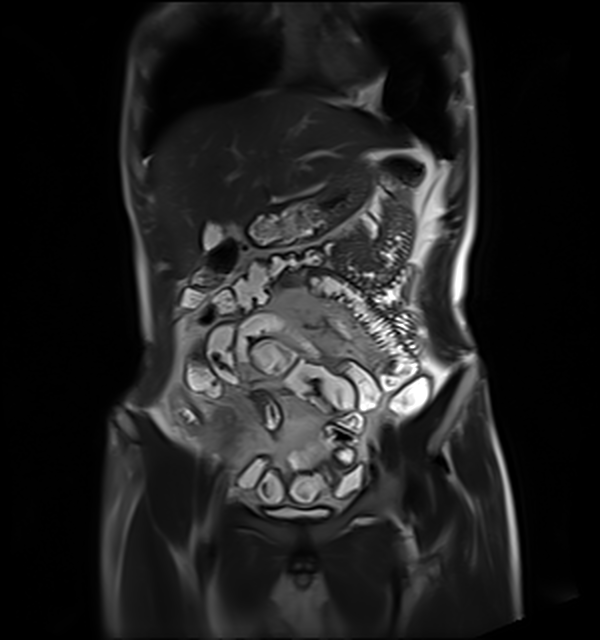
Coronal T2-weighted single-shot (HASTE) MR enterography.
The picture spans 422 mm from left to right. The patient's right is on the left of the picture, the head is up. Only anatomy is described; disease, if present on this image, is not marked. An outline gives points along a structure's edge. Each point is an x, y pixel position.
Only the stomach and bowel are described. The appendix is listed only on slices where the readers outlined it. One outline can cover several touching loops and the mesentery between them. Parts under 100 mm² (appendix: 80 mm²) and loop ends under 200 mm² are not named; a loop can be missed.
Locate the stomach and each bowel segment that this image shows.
The stomach lies at outline 348,166 361,166 371,172 373,189 367,201 343,223 305,243 267,249 250,245 244,235 244,226 256,212 270,204 315,194 320,186 333,182 338,172.
The small bowel appears in 3 parts: outline 178,394 193,404 203,416 203,423 193,431 178,419 172,409 172,400; outline 402,192 411,194 417,222 413,251 409,256 417,270 411,282 409,307 417,312 421,324 423,349 419,356 419,371 395,391 386,393 379,405 365,414 365,429 355,446 355,463 337,478 329,491 309,505 286,503 268,507 256,497 253,489 240,489 236,485 238,472 256,454 269,454 273,465 282,470 286,467 286,456 292,450 307,450 314,462 327,458 330,448 324,443 322,426 330,416 286,391 279,377 264,375 249,363 237,364 239,385 226,385 219,399 208,399 186,387 182,379 186,356 214,324 222,320 241,320 256,310 265,310 283,320 283,329 275,337 284,346 303,352 304,344 309,342 319,350 319,361 328,368 333,368 340,358 353,358 369,366 376,359 376,346 347,309 331,299 312,295 305,287 278,289 276,282 284,272 329,266 338,238 342,236 377,240 382,233 388,204; outline 256,388 267,390 283,410 283,425 275,439 264,429 260,412 248,397.
The transverse colon lies in 2 separate regions: outline 230,236 239,242 239,259 225,279 207,294 208,304 212,294 229,286 252,258 303,250 324,240 337,240 337,243 329,265 284,271 275,280 271,299 265,305 243,315 216,317 211,323 202,325 193,315 182,313 178,294 202,258; outline 392,154 411,156 423,162 423,181 417,187 404,189 391,198 385,208 381,233 377,239 344,235 344,228 352,216 368,203 374,191 378,162.
The descending colon occupies outline 422,372 433,378 431,397 417,411 405,417 394,417 386,409 388,398.
The sigmoid colon occupies outline 360,460 365,462 365,485 347,499 336,499 332,495 332,486 346,470.